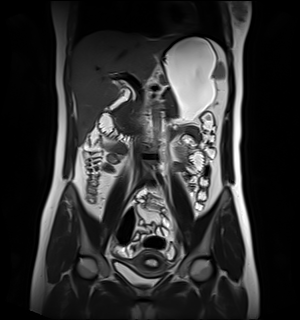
Bowel MRI (enterography), T2-weighted, coronal plane.
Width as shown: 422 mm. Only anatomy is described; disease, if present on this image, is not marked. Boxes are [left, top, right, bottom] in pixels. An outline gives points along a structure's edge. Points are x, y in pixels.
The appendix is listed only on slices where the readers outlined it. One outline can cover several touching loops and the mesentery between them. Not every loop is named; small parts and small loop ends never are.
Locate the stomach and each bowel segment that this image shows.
The stomach lies at box [161, 36, 217, 122].
The duodenum occupies outline 122,86 126,86 131,90 130,98 127,101 120,104 116,108 107,111 110,114 114,127 119,133 137,136 130,147 128,147 118,140 108,138 96,127 98,116 103,111 106,111 106,108 119,96 120,88.
The jejunum/ileum appears in 3 parts: box [102, 142, 127, 173]; outline 142,188 147,188 150,192 153,192 157,197 161,198 164,201 166,208 165,214 170,222 169,233 167,236 148,234 139,242 139,250 131,258 122,258 115,256 112,254 112,249 116,244 122,246 127,245 131,241 136,231 144,229 142,226 138,225 139,217 141,217 147,224 152,221 158,225 161,223 161,217 157,209 147,209 143,208 139,204 135,205 132,203 135,194; box [171, 125, 207, 196].
The ascending colon lies at box [82, 127, 103, 197].
The transverse colon is seen at box [203, 165, 211, 178].
Descending colon, 2 separate parts: outline 202,175 205,179 209,179 209,186 205,193 204,199 200,199 197,197 197,194 200,188 198,180; outline 204,111 210,111 213,114 216,124 215,140 213,142 216,153 213,159 209,159 207,157 203,147 202,129 199,116.
The sigmoid colon appears in 3 parts: box [115, 206, 135, 245]; outline 149,236 158,236 164,238 167,242 167,248 169,243 171,242 176,250 174,259 170,261 167,259 165,255 166,247 164,249 157,249 143,246 143,240; outline 207,191 207,198 203,203 204,206 200,211 197,211 194,207 194,204 196,201 196,195 198,199 204,200 206,198.